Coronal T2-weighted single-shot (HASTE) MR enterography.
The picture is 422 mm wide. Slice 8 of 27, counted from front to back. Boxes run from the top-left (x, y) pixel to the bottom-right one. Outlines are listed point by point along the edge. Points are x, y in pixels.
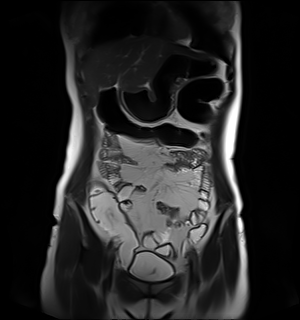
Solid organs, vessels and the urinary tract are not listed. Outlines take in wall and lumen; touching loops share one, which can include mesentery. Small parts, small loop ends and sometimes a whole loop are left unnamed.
Seen on this image: the stomach, the small bowel on both sides of the midline, the cecum on the patient's right, the ascending colon on the patient's right, the transverse colon on both sides of the midline, the descending colon on the patient's left and the sigmoid colon.
The stomach lies at outline 174,53 191,57 210,57 216,61 218,68 213,75 194,78 179,87 174,95 174,108 166,118 156,122 142,122 137,120 129,114 121,104 119,98 120,92 123,90 132,91 144,87 150,90 150,83 154,75 164,60.
The small bowel appears in 2 parts: outline 104,131 116,135 121,152 136,162 135,165 127,163 120,165 119,173 121,178 125,182 131,183 133,185 142,185 146,188 146,190 143,192 137,190 133,191 129,197 132,206 126,212 126,215 136,232 139,245 134,251 130,260 124,265 122,265 119,260 117,247 114,243 113,238 107,232 110,234 118,225 122,213 116,199 116,192 113,186 100,174 98,169 97,164 100,160 99,152 102,148 102,140 105,134, not counting the area inside outline 109,151 111,151 112,153 109,154; outline 194,148 202,149 208,155 207,165 211,181 211,187 208,197 210,206 207,210 206,215 202,222 199,223 196,226 182,225 179,227 175,227 172,225 168,240 169,242 166,242 157,246 154,249 154,251 149,250 145,248 141,243 143,234 148,231 165,230 167,228 166,221 171,218 167,214 161,213 157,209 156,203 158,201 161,201 171,207 179,208 178,214 174,218 171,219 173,222 185,220 190,212 198,206 199,185 195,180 196,175 193,171 175,172 170,170 167,166 167,163 171,163 173,161 169,154 171,150 187,151.
The cecum lies at outline 112,198 115,198 121,215 117,225 110,233 98,226 93,220 90,212 105,207.
The ascending colon is seen at outline 94,181 100,181 104,183 114,193 114,197 112,197 105,206 89,211 88,188 90,184.
Transverse colon, 2 separate parts: outline 113,87 116,90 118,105 133,122 149,127 168,122 182,128 190,129 196,133 205,133 207,135 207,140 205,142 198,142 192,147 183,147 165,145 155,141 134,141 123,135 109,131 99,119 95,106 99,93; box (176, 78) to (224, 124).
The descending colon is seen at outline 208,219 209,220 209,223 206,233 196,244 193,244 186,238 188,230 190,228 196,227.
The sigmoid colon lies in 2 separate regions: box (155, 243) to (178, 261); outline 185,239 187,239 189,242 194,245 190,245 186,250 185,254 180,255 180,247.